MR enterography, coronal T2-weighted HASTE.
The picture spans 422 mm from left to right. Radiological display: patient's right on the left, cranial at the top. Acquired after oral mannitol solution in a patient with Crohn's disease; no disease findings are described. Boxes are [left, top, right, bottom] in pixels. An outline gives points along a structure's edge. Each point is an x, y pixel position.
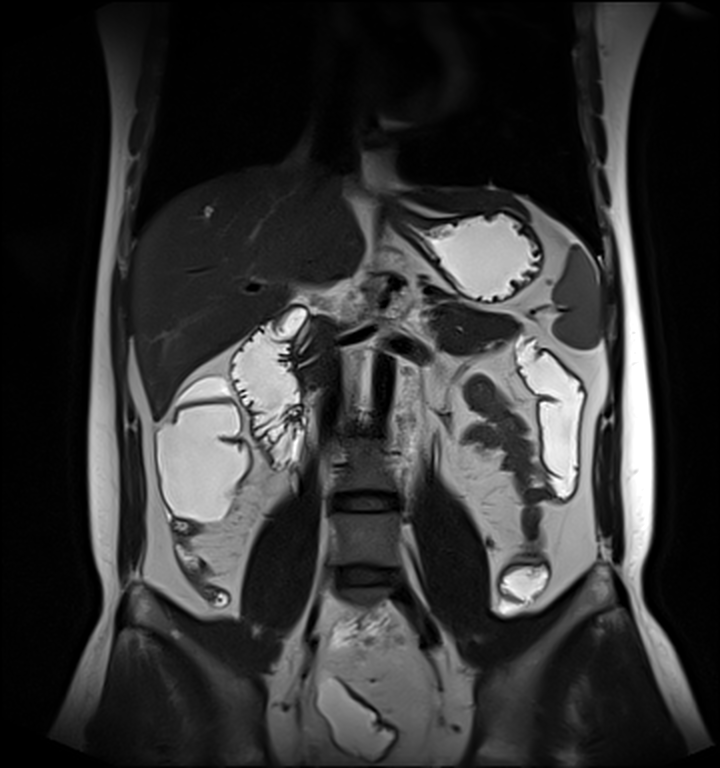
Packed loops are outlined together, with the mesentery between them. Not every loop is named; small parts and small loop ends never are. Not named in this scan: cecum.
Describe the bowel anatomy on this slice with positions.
Stomach: box [404, 210, 543, 303].
The duodenum occupies box [228, 304, 311, 471].
The small intestine appears in 3 parts: outline 178,520 189,520 194,526 203,528 201,533 189,538 191,551 209,566 205,581 212,586 227,588 231,603 221,607 214,605 190,587 172,551 172,540 176,535 174,522; box [330, 610, 387, 647]; outline 478,372 493,380 511,409 529,426 529,439 545,472 551,498 543,504 541,553 528,551 520,555 526,547 520,529 522,502 512,476 500,469 500,456 480,455 460,443 464,428 480,419 462,399 462,384.
Ascending colon: box [154, 374, 253, 531].
The descending colon appears in 2 parts: box [496, 552, 551, 615]; outline 520,338 535,338 540,346 549,348 583,380 587,390 581,420 579,485 567,503 556,503 546,485 546,472 540,463 536,396 516,373 514,363 514,344.
The rectum lies at box [314, 692, 399, 763].